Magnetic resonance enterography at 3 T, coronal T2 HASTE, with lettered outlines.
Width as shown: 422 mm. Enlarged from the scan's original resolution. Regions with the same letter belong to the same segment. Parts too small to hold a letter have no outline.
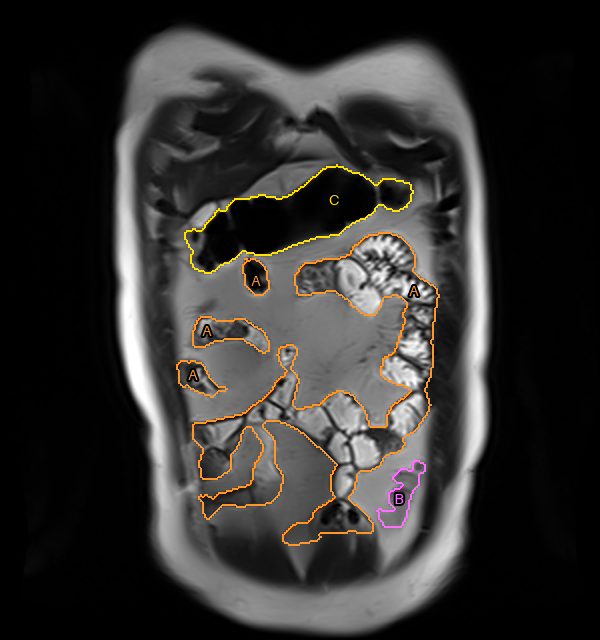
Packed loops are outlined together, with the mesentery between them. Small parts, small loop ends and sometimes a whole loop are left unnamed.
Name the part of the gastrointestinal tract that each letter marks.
A: small intestine
B: sigmoid colon
C: transverse colon